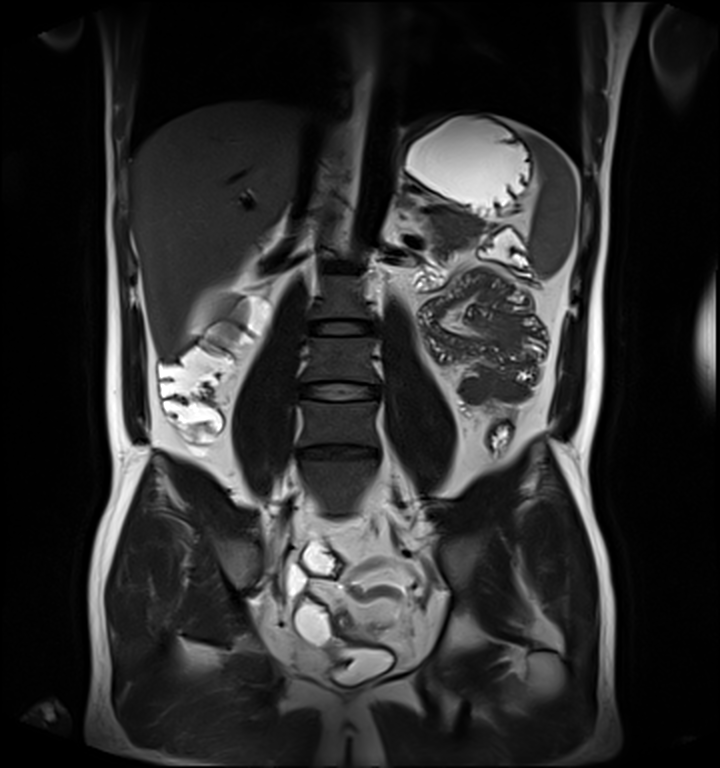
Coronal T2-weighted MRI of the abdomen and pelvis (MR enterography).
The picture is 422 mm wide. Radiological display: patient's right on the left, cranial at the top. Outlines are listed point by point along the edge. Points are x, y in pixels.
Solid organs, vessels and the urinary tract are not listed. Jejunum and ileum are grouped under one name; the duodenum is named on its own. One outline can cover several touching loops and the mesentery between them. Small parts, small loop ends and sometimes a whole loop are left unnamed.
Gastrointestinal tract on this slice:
- Stomach: outline 456,112 489,114 511,126 527,144 533,173 525,195 511,215 484,221 404,175 400,162 408,142
- Small intestine (jejunum and ileum): outline 296,560 309,576 309,589 332,612 345,610 353,620 353,629 347,635 334,637 323,647 306,643 292,627 292,604 284,591 284,574 288,564; outline 426,256 445,260 454,270 491,268 531,294 535,313 549,332 549,351 541,364 541,379 527,401 496,405 493,409 474,407 467,417 460,411 456,388 464,366 438,365 424,349 416,321 424,296 414,291 412,272
- Ascending colon: outline 210,324 215,324 220,336 241,349 231,375 215,388 215,401 225,416 225,427 200,455 190,449 160,409 156,362 173,362
- Transverse colon: outline 246,296 265,298 269,315 259,335 249,345 240,347 220,335 216,324 227,318 238,300
- Descending colon: outline 500,226 513,226 523,236 531,271 543,286 541,291 518,283 505,267 476,257 480,238; outline 510,408 517,414 515,433 505,449 492,453 484,445 484,434 492,420
- Sigmoid colon: outline 312,538 323,538 347,562 339,579 310,577 300,567 300,550
- Rectum: outline 342,638 389,646 397,654 397,663 391,671 373,681 357,687 340,687 326,675 332,665 326,646